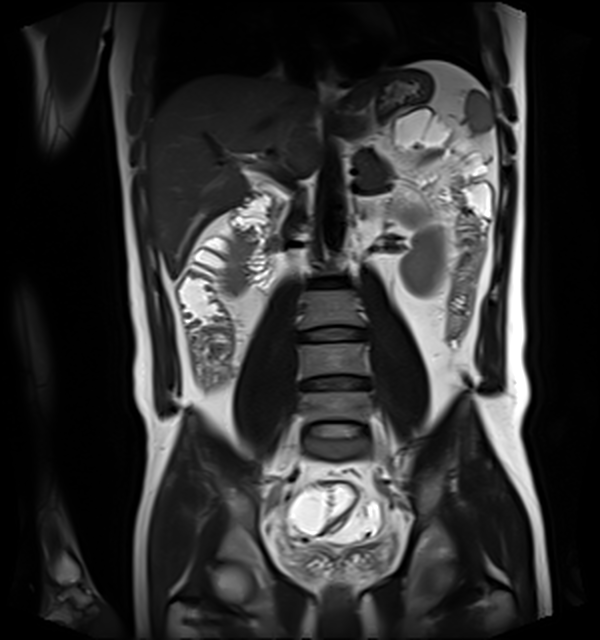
Coronal T2-weighted MRI of the abdomen and pelvis (MR enterography).
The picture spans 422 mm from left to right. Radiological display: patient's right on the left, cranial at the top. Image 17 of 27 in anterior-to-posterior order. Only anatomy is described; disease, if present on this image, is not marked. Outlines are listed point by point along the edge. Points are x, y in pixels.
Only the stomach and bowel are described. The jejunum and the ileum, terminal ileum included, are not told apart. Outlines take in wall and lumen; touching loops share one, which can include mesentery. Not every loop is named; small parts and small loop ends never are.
This slice shows the stomach on the left side, the duodenum on the right side, the small intestine on the right side, the cecum on the right side, the ascending colon on the right side, the transverse colon on the left side, the descending colon on the left side and the sigmoid colon.
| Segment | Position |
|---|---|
| stomach | outline 404,68 419,68 429,72 435,80 435,91 429,103 402,107 382,125 374,117 376,94 388,76 |
| duodenum | outline 254,190 267,190 287,202 275,222 275,229 269,234 269,239 261,250 262,254 275,256 273,265 277,270 277,277 269,285 252,283 244,273 244,262 258,242 236,235 228,223 228,216 |
| small intestine | outline 216,344 229,344 230,346 235,344 235,353 231,363 228,363 225,357 215,361 208,359 208,354 |
| cecum | outline 194,350 209,350 207,359 210,362 223,358 231,366 229,381 223,387 209,393 198,387 190,369 190,352 |
| ascending colon | outline 214,234 221,234 231,242 231,251 225,256 225,267 211,285 229,312 235,328 235,343 216,343 213,349 190,351 174,288 186,273 196,250 |
| transverse colon | outline 420,106 429,106 455,132 455,137 447,147 422,147 398,153 390,137 390,128 402,114 |
| descending colon | outline 462,140 471,142 483,154 481,161 487,166 487,173 471,181 491,182 495,190 495,211 487,226 485,259 475,282 473,321 459,345 450,349 444,341 444,322 448,313 446,298 450,293 454,264 462,255 454,245 454,224 462,208 450,197 450,186 456,179 450,166 458,160 450,152 |
| sigmoid colon | outline 318,480 349,480 359,490 359,501 351,510 348,524 358,514 364,515 364,506 370,500 381,502 381,531 375,537 351,543 328,543 325,537 300,531 290,521 290,504 302,488 |